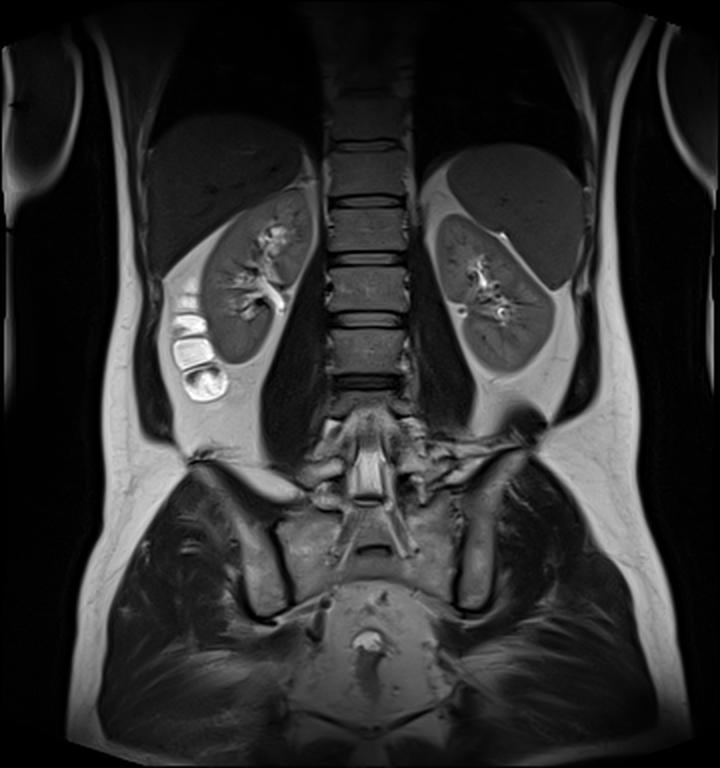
MR enterography, coronal T2-weighted HASTE.
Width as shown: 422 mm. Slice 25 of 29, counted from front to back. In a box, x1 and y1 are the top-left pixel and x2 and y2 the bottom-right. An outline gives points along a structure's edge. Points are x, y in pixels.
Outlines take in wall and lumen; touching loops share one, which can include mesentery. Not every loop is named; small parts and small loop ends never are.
This slice shows the ascending colon on the patient's right and the rectum.
{"ascending colon": "box x1=170 y1=292 x2=229 y2=403", "rectum": "outline 364,628 383,632 391,648 377,664 381,693 373,705 362,699 356,681 358,652 350,645 352,638"}